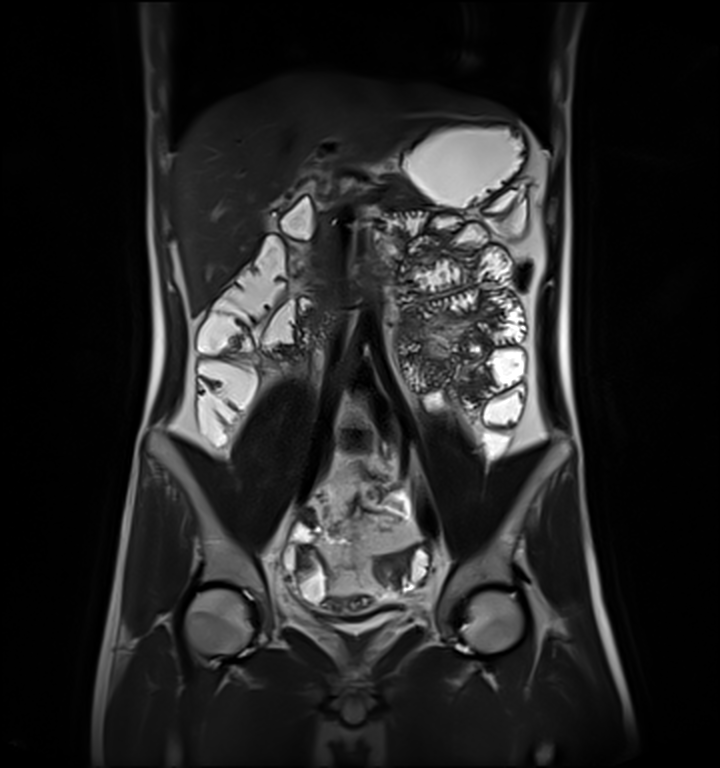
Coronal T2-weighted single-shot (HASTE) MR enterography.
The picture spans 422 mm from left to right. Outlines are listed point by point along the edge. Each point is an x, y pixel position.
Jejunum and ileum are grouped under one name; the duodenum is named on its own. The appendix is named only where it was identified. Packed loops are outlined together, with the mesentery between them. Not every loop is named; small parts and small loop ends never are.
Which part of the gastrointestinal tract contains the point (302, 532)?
Jejunum/ileum.
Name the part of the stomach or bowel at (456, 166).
Stomach.
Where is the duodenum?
Outline 302,194 309,194 315,200 319,219 313,239 296,243 278,231 276,218; outline 410,208 421,208 429,215 415,235 405,238 403,261 385,295 377,303 354,305 340,311 333,325 315,345 298,345 298,328 310,306 316,303 320,288 328,284 347,284 350,278 360,273 364,260 370,257 372,222 386,210.
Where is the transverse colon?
Outline 270,314 271,315 255,330 257,332 257,347 259,348 257,351 254,351 253,353 236,353 231,357 226,357 226,354 230,350 233,350 238,344 241,344 246,339 248,332 256,324 259,324; outline 516,184 525,185 511,200 509,209 505,213 496,213 495,215 482,215 480,213 484,204 487,204 494,196 503,192 506,188.
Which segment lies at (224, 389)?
Ascending colon.
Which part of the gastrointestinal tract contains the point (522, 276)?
Descending colon.
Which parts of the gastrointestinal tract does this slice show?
Seen on this image: the stomach on the patient's left, the duodenum on both sides of the midline, the jejunum/ileum on both sides of the midline, the ascending colon on the patient's right, the transverse colon on both sides of the midline and the descending colon on the patient's left.